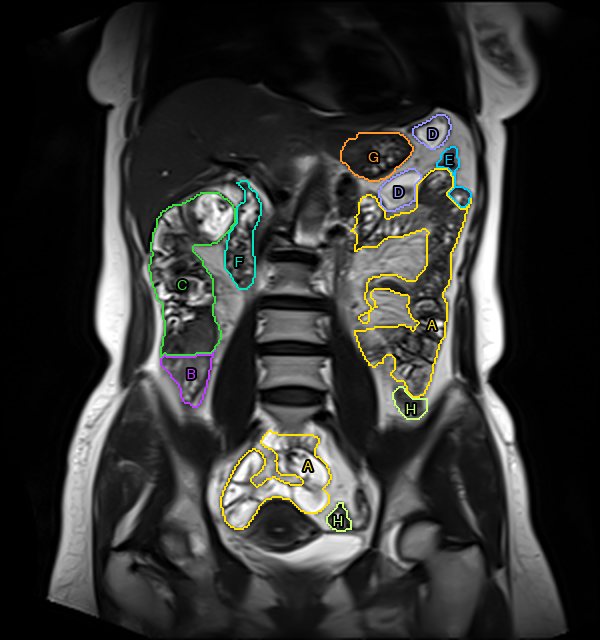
Bowel MRI (enterography), T2-weighted, coronal plane, with regions outlined and lettered.
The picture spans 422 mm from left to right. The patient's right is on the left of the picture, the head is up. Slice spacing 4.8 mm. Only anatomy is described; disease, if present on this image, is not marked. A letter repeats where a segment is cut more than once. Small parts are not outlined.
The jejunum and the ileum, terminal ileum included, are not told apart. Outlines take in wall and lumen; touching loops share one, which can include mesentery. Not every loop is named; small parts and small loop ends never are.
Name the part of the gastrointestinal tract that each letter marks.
A: small intestine
B: cecum
C: ascending colon
D: transverse colon
E: descending colon
F: duodenum
G: stomach
H: sigmoid colon